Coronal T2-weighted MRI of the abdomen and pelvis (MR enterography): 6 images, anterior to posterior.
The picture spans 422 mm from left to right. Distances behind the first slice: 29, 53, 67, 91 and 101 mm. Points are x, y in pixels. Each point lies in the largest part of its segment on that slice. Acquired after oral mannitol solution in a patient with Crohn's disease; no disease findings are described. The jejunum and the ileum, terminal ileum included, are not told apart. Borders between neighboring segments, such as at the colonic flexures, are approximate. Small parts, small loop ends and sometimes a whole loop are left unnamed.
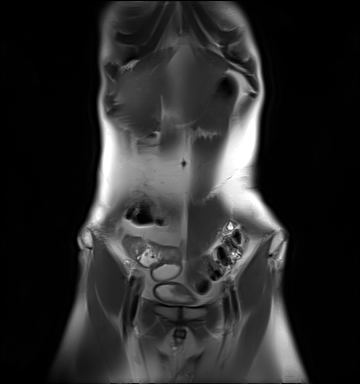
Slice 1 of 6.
Stomach (226, 89), small intestine (jejunum and ileum) (144, 258), transverse colon (143, 218), descending colon (226, 254), sigmoid colon (196, 274).
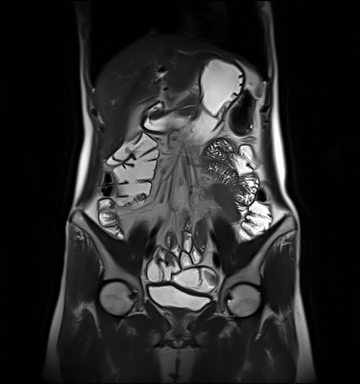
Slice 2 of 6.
Stomach (221, 82), duodenum (159, 106), small intestine (jejunum and ileum) (251, 183), ascending colon (108, 186), transverse colon (134, 164), descending colon (258, 220), sigmoid colon (203, 279).
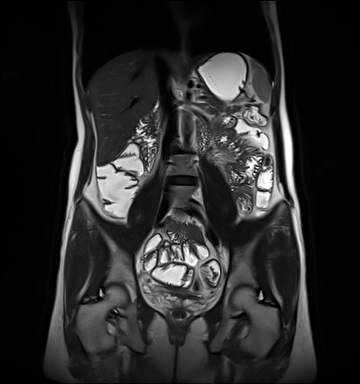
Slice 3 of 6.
Stomach (225, 74), duodenum (146, 135), small intestine (jejunum and ileum) (251, 164), cecum (107, 208), ascending colon (117, 182), transverse colon (250, 132), descending colon (265, 180), sigmoid colon (173, 275).
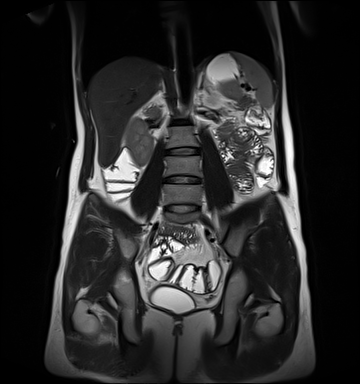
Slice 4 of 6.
Stomach (223, 68), small intestine (jejunum and ileum) (255, 149), ascending colon (120, 178), descending colon (256, 116), sigmoid colon (199, 280), rectum (171, 298).
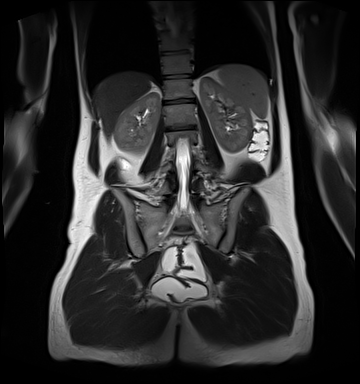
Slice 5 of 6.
Ascending colon (124, 164), descending colon (258, 148), sigmoid colon (186, 256), rectum (182, 285).
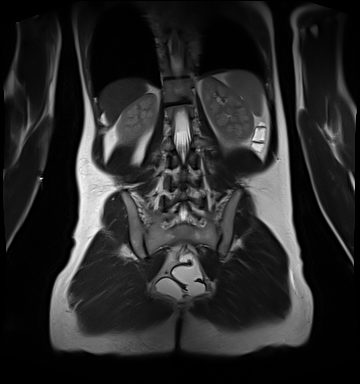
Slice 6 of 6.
Descending colon (258, 140), sigmoid colon (187, 256), rectum (184, 281).
Course from stomach to rectum: stomach on slices 1, 2, 3 and 4; duodenum on slices 2 and 3; small intestine (jejunum and ileum) on slices 1, 2, 3 and 4; cecum on slice 3; ascending colon on slices 2, 3, 4 and 5; transverse colon on slices 1, 2 and 3; descending colon on slices 1, 2, 3, 4, 5 and 6; sigmoid colon on slices 1, 2, 3, 4, 5 and 6; rectum on slices 4, 5 and 6.